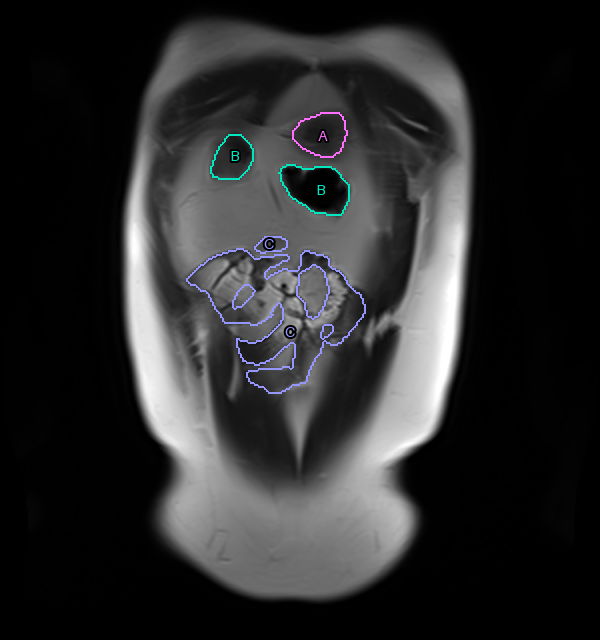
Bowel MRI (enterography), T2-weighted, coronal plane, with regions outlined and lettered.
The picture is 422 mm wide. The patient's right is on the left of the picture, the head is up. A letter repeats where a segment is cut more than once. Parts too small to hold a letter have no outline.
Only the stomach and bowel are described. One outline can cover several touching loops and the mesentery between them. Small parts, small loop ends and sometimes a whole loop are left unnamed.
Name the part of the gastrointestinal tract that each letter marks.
A: stomach
B: transverse colon
C: small intestine